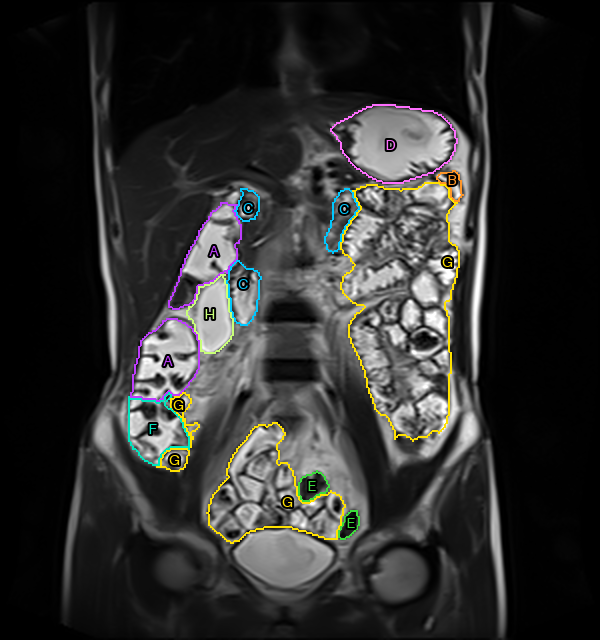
Coronal T2-weighted single-shot (HASTE) MR enterography, with regions outlined and lettered.
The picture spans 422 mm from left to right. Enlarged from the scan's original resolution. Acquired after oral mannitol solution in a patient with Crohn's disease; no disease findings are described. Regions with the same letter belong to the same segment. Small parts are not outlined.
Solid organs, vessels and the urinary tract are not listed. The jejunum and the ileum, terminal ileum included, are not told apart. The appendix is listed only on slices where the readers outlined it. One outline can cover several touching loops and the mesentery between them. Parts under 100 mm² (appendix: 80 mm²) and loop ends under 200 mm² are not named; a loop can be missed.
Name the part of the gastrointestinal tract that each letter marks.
A: ascending colon
B: descending colon
C: duodenum
D: stomach
E: sigmoid colon
F: cecum
G: small intestine
H: transverse colon